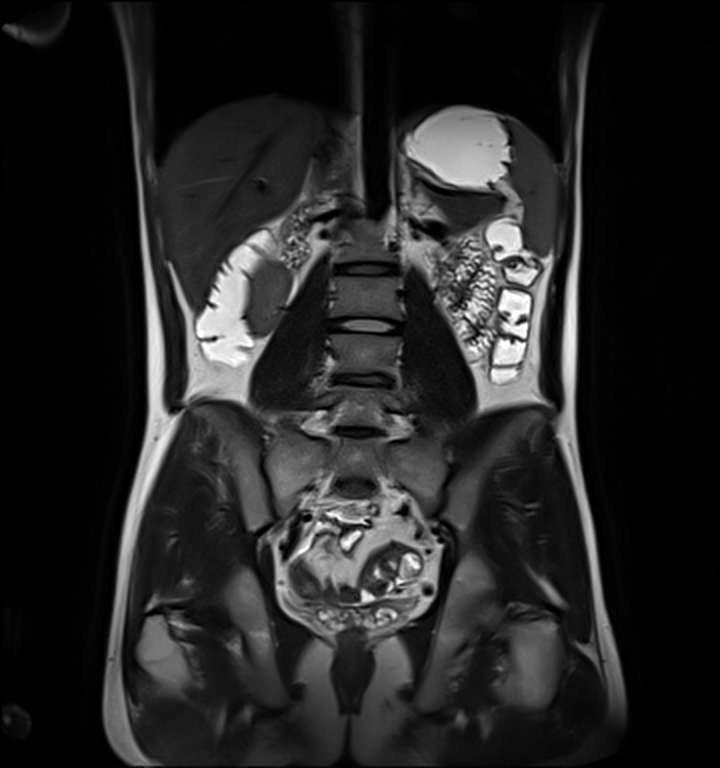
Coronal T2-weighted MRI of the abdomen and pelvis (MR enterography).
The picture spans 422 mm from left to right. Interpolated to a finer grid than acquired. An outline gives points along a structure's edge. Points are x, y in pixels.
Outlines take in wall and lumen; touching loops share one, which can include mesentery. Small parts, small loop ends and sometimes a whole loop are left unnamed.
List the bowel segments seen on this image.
This slice shows the stomach to the left of the midline, the duodenum to the right of the midline, the small intestine on both sides of the midline, the ascending colon to the right of the midline, the descending colon to the left of the midline and the sigmoid colon.
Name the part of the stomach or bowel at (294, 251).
Duodenum.
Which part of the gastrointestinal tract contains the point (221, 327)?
Ascending colon.
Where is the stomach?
Outline 448,104 489,108 507,122 513,134 515,157 505,189 474,193 444,185 402,153 402,136 424,116.
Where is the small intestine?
Outline 392,538 401,538 406,546 415,548 423,560 421,573 393,591 377,597 362,591 359,603 338,607 331,603 312,603 288,585 290,566 299,562 324,588 328,574 335,576 336,592 342,591 342,582 357,588 360,570 366,560 378,548 389,544, not counting the area inside outline 390,556 397,558 395,569 390,569 388,567 388,564 390,563; outline 322,514 336,522 369,526 349,555 340,551 335,537 322,537 300,553 300,542 306,528; outline 462,234 479,238 497,272 495,333 481,359 472,359 456,335 432,285 430,252.
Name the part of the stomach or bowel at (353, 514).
Sigmoid colon.